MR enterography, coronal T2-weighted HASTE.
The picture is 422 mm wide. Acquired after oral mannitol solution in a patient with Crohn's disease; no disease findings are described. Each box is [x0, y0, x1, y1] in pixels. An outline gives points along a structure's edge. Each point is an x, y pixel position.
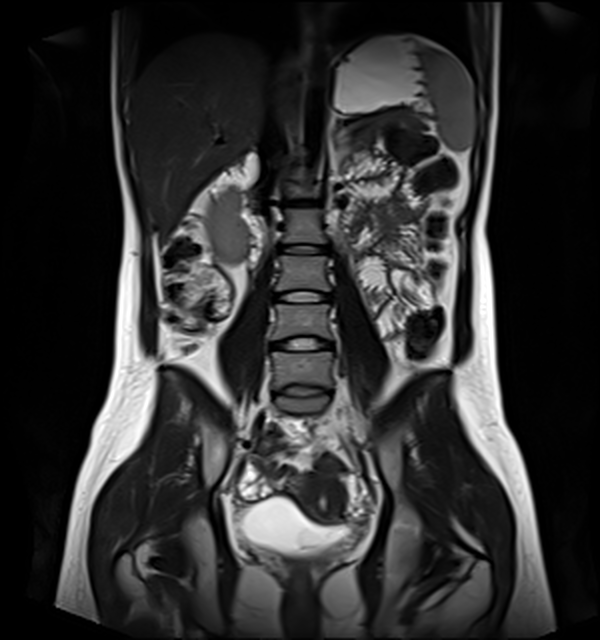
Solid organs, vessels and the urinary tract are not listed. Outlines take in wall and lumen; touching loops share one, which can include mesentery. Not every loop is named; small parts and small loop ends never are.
The stomach is seen at box [330, 34, 431, 117].
Duodenum: outline 250,150 259,156 261,175 257,185 249,192 249,211 263,232 261,251 253,267 248,262 252,255 250,246 256,232 242,217 244,206 240,194 228,191 215,201 210,201 208,197 208,188 214,176.
The jejunum/ileum lies in 2 separate regions: outline 250,460 253,471 258,476 269,478 269,487 275,492 270,493 263,501 246,501 236,487 244,464; box [334, 146, 435, 339].
The cecum lies at box [154, 302, 223, 359].
Ascending colon: box [160, 214, 235, 321].
Transverse colon, 2 separate parts: box [424, 210, 447, 251]; box [428, 258, 447, 281].
Descending colon, 2 separate parts: outline 390,122 405,122 418,132 427,132 437,138 439,149 435,155 449,154 459,166 459,179 453,189 438,191 433,195 422,195 416,191 416,170 431,164 436,156 422,157 415,165 398,163 382,145 382,130; outline 434,306 445,310 443,312 445,316 443,331 440,331 437,325 435,327 422,327 421,325 408,327 416,312 427,312.
The sigmoid colon appears in 4 parts: outline 254,458 264,462 287,462 299,466 301,471 291,482 291,493 276,493 270,487 270,478 254,471; box [256, 422, 287, 457]; box [314, 450, 347, 475]; box [402, 326, 441, 361].
The rectum is seen at box [288, 570, 313, 591].